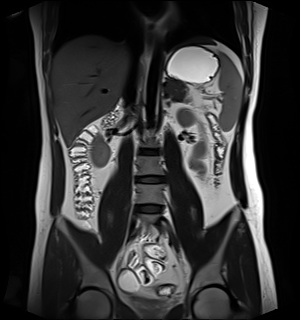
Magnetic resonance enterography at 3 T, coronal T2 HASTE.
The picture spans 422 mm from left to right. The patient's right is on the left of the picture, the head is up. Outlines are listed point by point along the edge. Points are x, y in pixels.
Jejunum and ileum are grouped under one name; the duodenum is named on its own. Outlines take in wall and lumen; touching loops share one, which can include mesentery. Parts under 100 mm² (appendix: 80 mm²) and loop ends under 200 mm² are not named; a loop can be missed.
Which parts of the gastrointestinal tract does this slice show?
Seen on this image: the stomach on the left side, the duodenum on the right side, the small intestine on both sides, the ascending colon on the right side, the descending colon on the left side and the sigmoid colon.
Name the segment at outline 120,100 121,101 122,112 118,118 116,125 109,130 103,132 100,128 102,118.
Duodenum.
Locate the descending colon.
Outline 206,112 211,112 216,116 219,129 227,142 227,148 221,170 222,173 220,175 214,174 215,139 213,137 209,123 204,115.
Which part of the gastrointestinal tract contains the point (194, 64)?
Stomach.
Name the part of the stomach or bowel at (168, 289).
Sigmoid colon.